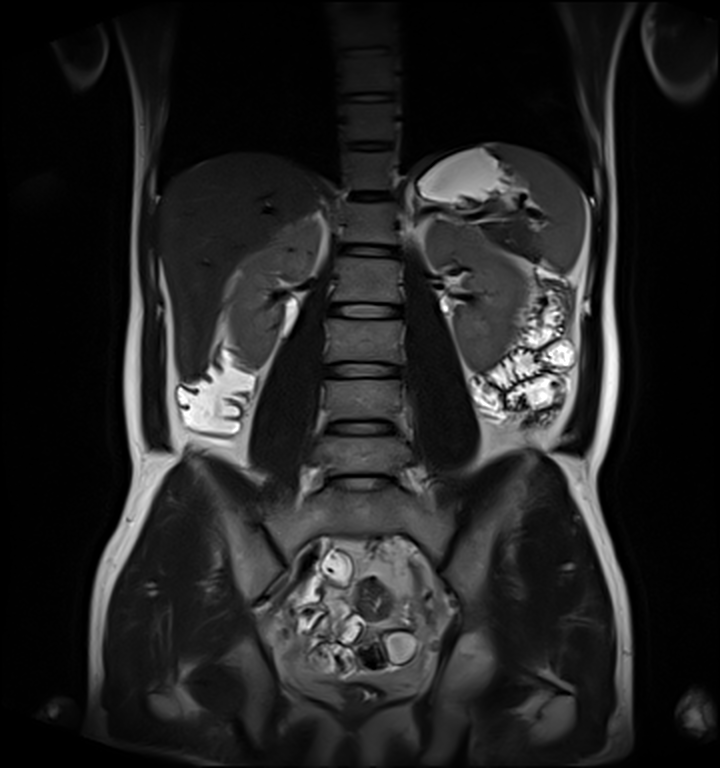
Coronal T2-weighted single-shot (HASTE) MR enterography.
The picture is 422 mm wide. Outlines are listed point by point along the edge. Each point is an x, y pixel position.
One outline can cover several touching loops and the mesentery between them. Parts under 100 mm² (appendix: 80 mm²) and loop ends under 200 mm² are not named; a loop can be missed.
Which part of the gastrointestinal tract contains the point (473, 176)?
Stomach.
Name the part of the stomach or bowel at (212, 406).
Ascending colon.
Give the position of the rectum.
Outline (344, 682) (367, 682) (383, 690) (385, 695) (371, 709) (352, 713) (346, 709) (340, 695) (340, 686).
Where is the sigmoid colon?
Outline (366, 576) (379, 578) (391, 592) (393, 611) (389, 617) (370, 621) (358, 613) (354, 605) (354, 588).
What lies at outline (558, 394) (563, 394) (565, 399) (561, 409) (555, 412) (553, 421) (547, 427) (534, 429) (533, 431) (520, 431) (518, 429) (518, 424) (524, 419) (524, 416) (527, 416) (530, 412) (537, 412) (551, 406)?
Descending colon.
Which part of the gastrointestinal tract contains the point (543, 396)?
Small bowel.
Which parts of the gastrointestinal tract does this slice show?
Seen on this image: the stomach to the left of the midline, the small bowel on both sides of the midline, the ascending colon to the right of the midline, the descending colon to the left of the midline, the sigmoid colon and the rectum.